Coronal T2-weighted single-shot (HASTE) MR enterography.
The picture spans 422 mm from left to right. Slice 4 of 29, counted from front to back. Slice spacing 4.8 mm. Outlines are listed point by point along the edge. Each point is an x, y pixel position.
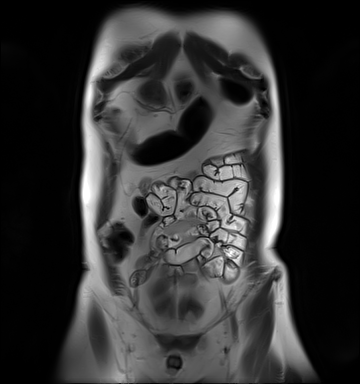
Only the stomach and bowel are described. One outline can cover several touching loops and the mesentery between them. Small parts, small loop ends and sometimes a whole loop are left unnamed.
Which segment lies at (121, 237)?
Cecum.
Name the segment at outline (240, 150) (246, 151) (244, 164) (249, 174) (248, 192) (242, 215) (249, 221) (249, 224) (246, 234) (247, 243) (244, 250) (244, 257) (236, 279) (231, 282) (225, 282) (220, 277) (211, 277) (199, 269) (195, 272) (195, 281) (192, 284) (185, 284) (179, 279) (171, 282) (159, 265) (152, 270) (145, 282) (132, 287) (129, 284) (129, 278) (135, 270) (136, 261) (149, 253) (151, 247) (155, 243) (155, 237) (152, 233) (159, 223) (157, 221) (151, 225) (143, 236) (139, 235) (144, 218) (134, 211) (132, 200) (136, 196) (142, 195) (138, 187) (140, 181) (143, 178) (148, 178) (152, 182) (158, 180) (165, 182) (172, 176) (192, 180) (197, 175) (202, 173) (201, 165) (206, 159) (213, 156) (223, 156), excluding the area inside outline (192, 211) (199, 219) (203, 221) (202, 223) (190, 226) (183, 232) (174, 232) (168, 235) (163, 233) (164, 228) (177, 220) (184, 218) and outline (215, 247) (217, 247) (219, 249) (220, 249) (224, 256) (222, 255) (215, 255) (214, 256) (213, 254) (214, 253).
Jejunum/ileum.
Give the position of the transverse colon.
Outline (199, 96) (207, 100) (214, 115) (208, 129) (194, 146) (175, 159) (152, 166) (137, 165) (129, 159) (127, 149) (130, 145) (139, 144) (146, 138) (166, 130) (175, 130) (183, 111); outline (224, 77) (229, 77) (242, 83) (252, 95) (250, 101) (244, 105) (236, 105) (225, 98) (219, 88) (219, 80).
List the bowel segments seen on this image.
The slice passes through the stomach, the jejunum/ileum on both sides of the midline, the cecum to the right of the midline and the transverse colon on both sides of the midline.